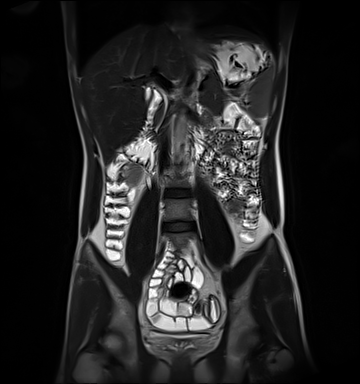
Magnetic resonance enterography at 3 T, coronal T2 HASTE.
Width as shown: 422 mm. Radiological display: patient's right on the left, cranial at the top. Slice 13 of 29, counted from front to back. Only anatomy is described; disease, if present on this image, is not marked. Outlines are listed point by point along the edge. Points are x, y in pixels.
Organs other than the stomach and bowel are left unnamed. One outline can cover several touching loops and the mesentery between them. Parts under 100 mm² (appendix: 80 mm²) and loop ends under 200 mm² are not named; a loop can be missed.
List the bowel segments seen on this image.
This slice shows the stomach on the patient's left, the duodenum, the small intestine (jejunum and ileum) on both sides of the midline, the cecum on the patient's right, the ascending colon on the patient's right, the transverse colon on the patient's left, the descending colon on the patient's left, the sigmoid colon and the rectum.
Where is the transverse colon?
Outline 230,101 236,102 244,109 250,117 250,120 247,123 241,120 235,125 234,128 228,128 223,125 222,112 226,104.
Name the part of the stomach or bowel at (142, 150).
Duodenum.
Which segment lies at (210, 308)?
Sigmoid colon.
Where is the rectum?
Outline 179,282 186,282 191,285 185,300 173,299 169,295 172,286.